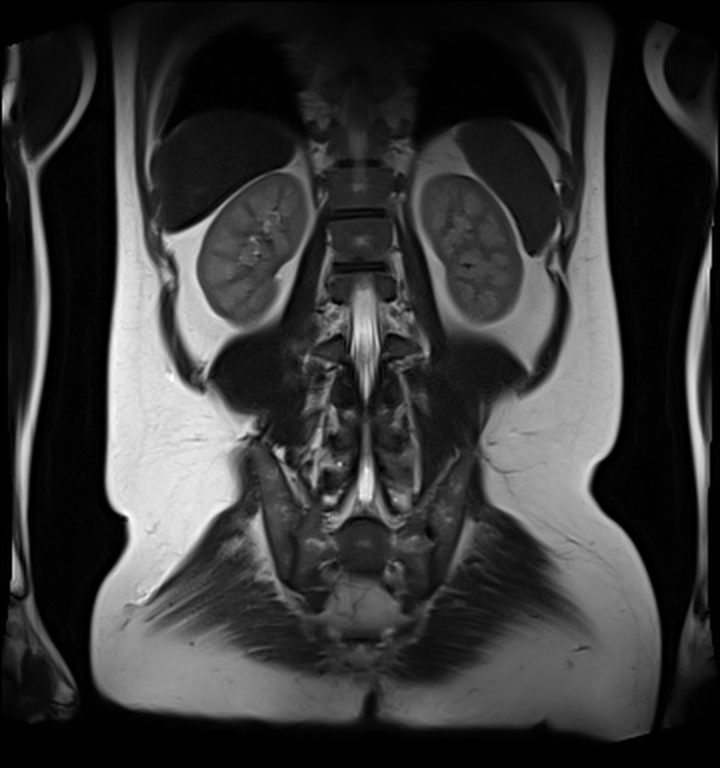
Coronal T2-weighted MRI of the abdomen and pelvis (MR enterography).
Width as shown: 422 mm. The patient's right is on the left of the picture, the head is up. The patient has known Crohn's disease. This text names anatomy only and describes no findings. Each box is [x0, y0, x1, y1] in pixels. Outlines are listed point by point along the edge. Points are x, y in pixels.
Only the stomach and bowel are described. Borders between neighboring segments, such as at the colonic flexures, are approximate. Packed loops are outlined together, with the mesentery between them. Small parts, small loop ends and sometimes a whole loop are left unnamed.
This image shows no part of the stomach, small intestine, colon or rectum.